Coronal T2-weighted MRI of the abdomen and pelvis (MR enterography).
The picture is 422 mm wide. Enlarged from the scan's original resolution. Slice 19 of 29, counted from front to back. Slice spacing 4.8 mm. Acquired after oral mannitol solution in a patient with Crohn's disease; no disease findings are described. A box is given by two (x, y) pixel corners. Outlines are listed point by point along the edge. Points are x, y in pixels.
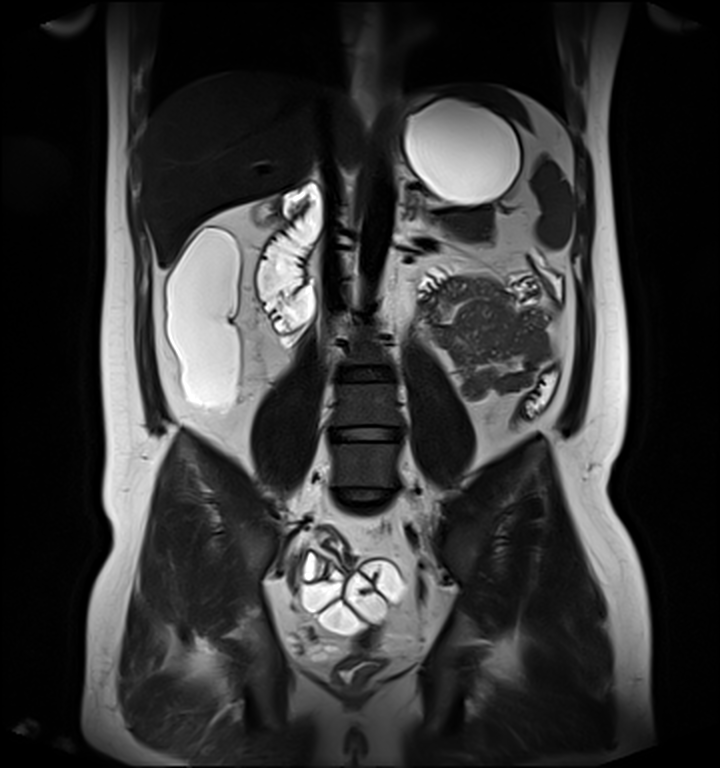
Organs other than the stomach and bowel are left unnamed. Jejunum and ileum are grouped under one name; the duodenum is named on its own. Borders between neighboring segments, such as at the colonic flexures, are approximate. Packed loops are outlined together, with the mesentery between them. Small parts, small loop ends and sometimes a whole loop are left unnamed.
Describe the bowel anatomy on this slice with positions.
Stomach, 2 separate parts: box (248, 198)-(277, 225); box (400, 94)-(523, 205).
The duodenum lies at box (252, 180)-(325, 351).
Small intestine, 2 separate parts: box (296, 548)-(407, 637); box (416, 266)-(553, 401).
The ascending colon lies at box (162, 224)-(243, 413).
The descending colon appears in 2 parts: outline (552, 362) (559, 362) (561, 377) (547, 409) (530, 421) (526, 410) (518, 407) (512, 417) (518, 400) (536, 387) (540, 372); outline (534, 248) (547, 258) (552, 268) (565, 276) (565, 303) (557, 313) (552, 313) (548, 305) (542, 280) (524, 259).
The sigmoid colon lies at outline (318, 526) (335, 528) (349, 544) (357, 565) (340, 565) (320, 545) (316, 537).
The rectum lies at outline (374, 624) (381, 629) (371, 657) (385, 658) (387, 665) (361, 689) (344, 689) (332, 681) (332, 668) (354, 653) (354, 636).